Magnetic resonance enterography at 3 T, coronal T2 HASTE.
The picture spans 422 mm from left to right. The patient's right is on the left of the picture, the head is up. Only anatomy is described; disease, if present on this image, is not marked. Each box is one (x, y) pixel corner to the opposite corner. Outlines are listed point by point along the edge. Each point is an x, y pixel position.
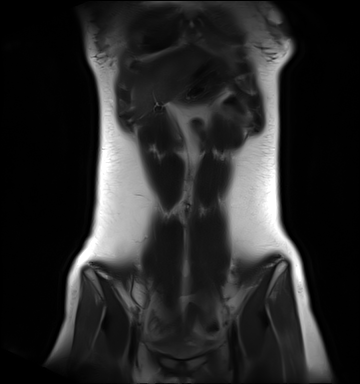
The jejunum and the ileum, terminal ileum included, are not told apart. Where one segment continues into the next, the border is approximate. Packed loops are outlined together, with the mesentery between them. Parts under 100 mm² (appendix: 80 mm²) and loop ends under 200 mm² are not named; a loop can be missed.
{"stomach": "outline 156,106 164,108 164,114 147,120 143,119 143,117; box (176, 60) to (230, 104)", "small intestine (jejunum and ileum)": "box (130, 275) to (149, 307)", "transverse colon": "box (190, 118) to (202, 132); box (222, 95) to (244, 114)"}